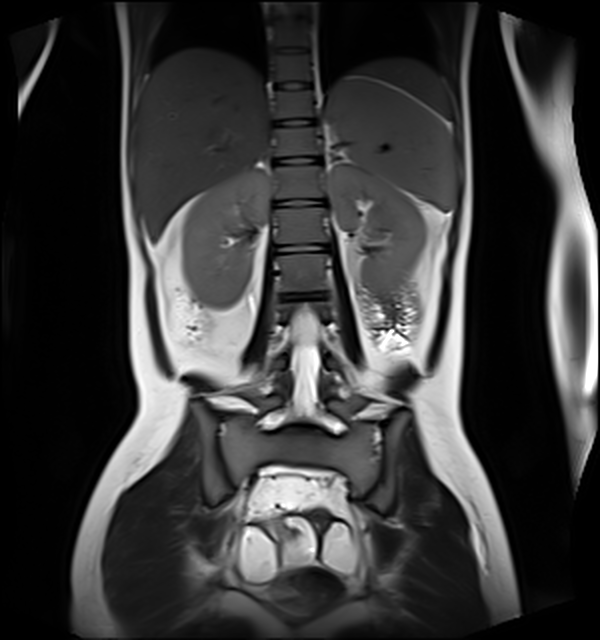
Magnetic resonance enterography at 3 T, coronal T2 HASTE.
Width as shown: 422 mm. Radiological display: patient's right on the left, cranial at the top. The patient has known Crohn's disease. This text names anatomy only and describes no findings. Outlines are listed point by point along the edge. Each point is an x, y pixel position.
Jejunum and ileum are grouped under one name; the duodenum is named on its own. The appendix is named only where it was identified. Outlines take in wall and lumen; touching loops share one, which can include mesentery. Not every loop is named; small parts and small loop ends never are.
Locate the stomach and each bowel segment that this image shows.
The jejunum/ileum appears in 2 parts: outline 278,476 309,480 324,488 334,478 341,478 345,484 343,517 320,501 303,509 282,509 256,521 281,548 292,539 292,534 280,525 282,520 290,514 303,516 315,526 319,545 311,561 297,567 290,567 282,561 277,575 269,583 248,585 238,575 238,542 248,521 244,517 244,508 248,505 256,478; outline 358,286 365,286 378,298 402,290 415,290 419,296 419,325 391,355 378,351 368,337 356,299.
The ascending colon lies at outline 178,290 197,302 201,310 203,335 197,341 182,339 172,325 168,304.
The sigmoid colon is seen at outline 308,508 327,508 334,518 343,518 353,524 361,557 359,567 351,577 338,575 318,563 322,543 320,526 315,519 306,517.
The rectum lies at outline 316,564 347,578 341,580 343,595 313,617 290,617 274,603 266,584 282,570.